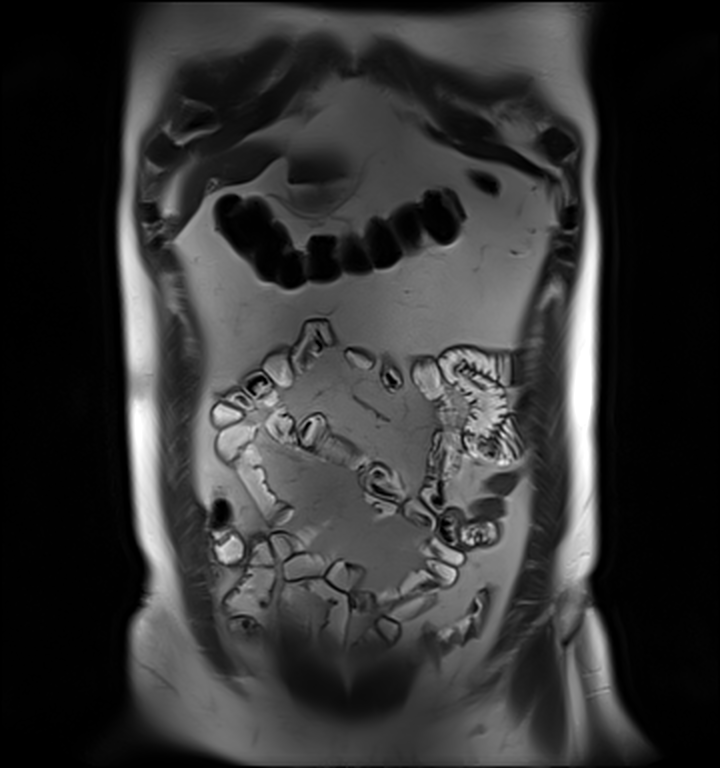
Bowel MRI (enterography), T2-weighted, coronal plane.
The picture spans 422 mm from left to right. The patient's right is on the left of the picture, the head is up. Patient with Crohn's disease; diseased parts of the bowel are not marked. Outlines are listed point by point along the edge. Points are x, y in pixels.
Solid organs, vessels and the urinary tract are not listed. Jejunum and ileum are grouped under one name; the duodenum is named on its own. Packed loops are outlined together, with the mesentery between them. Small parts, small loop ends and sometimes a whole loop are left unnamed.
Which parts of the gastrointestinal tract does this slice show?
Seen on this image: the small intestine (jejunum and ileum) on both sides of the midline, the cecum on the patient's right, the ascending colon on the patient's right, the transverse colon on both sides of the midline, the descending colon on the patient's left and the sigmoid colon on the patient's left.
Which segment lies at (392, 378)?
Small intestine (jejunum and ileum).
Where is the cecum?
Outline (212, 516) (217, 516) (220, 522) (225, 522) (232, 532) (243, 538) (243, 561) (222, 565) (214, 559) (212, 538) (208, 535).
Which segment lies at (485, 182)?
Transverse colon.